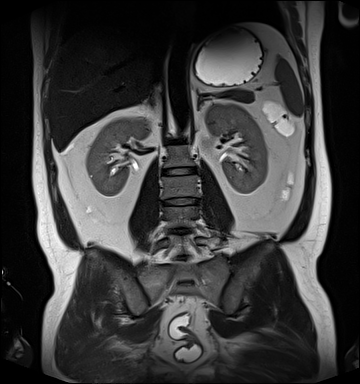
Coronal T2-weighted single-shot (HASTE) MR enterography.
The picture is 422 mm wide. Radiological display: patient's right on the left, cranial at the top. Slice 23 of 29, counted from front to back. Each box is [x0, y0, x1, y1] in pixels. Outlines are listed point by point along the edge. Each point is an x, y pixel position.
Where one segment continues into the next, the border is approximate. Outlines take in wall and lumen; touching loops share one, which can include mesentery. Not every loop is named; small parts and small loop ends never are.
Seen on this image: the stomach, the descending colon on the left side, the sigmoid colon and the rectum.
{"stomach": "box [193, 26, 263, 87]", "descending colon": "box [261, 99, 295, 137]; box [279, 171, 295, 201]", "sigmoid colon": "outline 185,311 189,312 191,315 190,323 187,326 182,324 179,316 176,315", "rectum": "outline 174,316 178,316 180,323 186,326 203,346 203,354 192,363 179,363 173,358 174,350 187,342 185,340 174,340 168,335 168,324"}